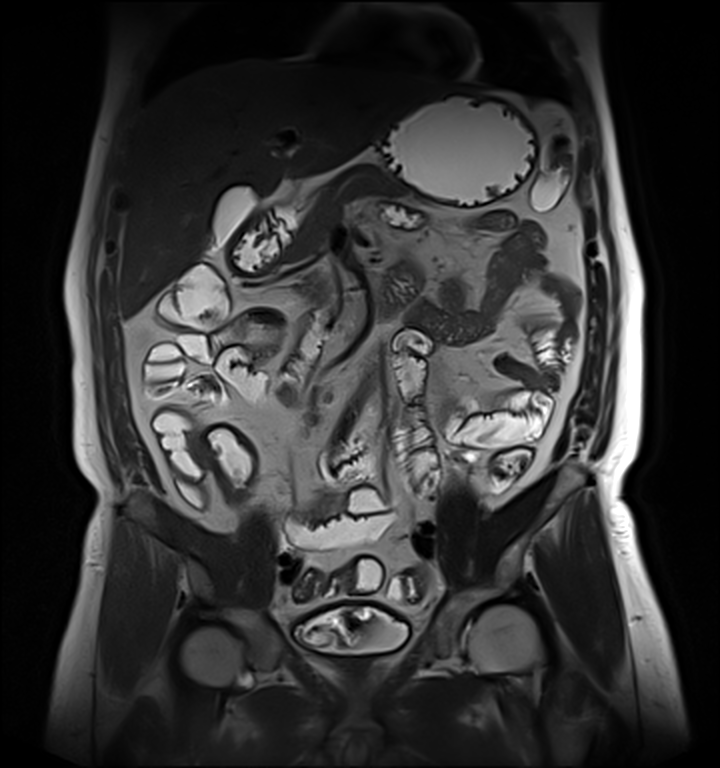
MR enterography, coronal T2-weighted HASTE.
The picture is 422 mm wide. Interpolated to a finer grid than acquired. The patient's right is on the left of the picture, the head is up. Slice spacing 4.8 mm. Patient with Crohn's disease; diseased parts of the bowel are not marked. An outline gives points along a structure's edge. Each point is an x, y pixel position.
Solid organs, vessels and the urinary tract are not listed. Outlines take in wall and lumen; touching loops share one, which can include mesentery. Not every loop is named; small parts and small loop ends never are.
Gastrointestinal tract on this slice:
- Stomach: outline (270, 202) (291, 202) (299, 208) (301, 227) (295, 241) (263, 273) (230, 273) (224, 267) (228, 236) (244, 218); outline (456, 92) (479, 92) (509, 100) (527, 116) (539, 138) (539, 157) (527, 179) (509, 197) (481, 209) (454, 209) (430, 201) (410, 191) (380, 161) (380, 138) (388, 128) (416, 104)
- Duodenum: outline (402, 260) (413, 260) (425, 270) (425, 287) (411, 305) (385, 325) (380, 325) (376, 297) (378, 282) (392, 262) (397, 264)
- Small intestine: outline (266, 302) (283, 306) (291, 316) (291, 327) (281, 340) (279, 353) (263, 368) (268, 384) (282, 365) (300, 314) (323, 310) (327, 316) (323, 353) (315, 360) (297, 399) (285, 407) (274, 405) (271, 399) (244, 399) (229, 383) (227, 395) (231, 399) (225, 405) (210, 405) (188, 395) (182, 386) (210, 368) (194, 365) (178, 343) (178, 336) (215, 334) (244, 308); outline (214, 422) (229, 422) (243, 430) (259, 450) (255, 493) (235, 509) (226, 503) (214, 472) (192, 455) (190, 447) (202, 428); outline (382, 416) (387, 420) (387, 469) (395, 510) (387, 531) (375, 543) (357, 547) (298, 549) (290, 545) (280, 523) (282, 516) (291, 514) (298, 522) (309, 522) (310, 518) (321, 520) (344, 511) (342, 494) (346, 492) (326, 489) (318, 483) (314, 456) (325, 452) (323, 455) (331, 458) (352, 438) (361, 438) (365, 446) (378, 431); outline (380, 198) (417, 206) (427, 212) (429, 219) (415, 231) (388, 227) (376, 215) (376, 200); outline (496, 206) (513, 210) (520, 218) (531, 218) (547, 230) (547, 265) (581, 294) (575, 316) (579, 339) (569, 367) (561, 374) (561, 387) (551, 394) (555, 413) (545, 435) (535, 445) (486, 451) (473, 466) (473, 475) (467, 467) (444, 459) (443, 477) (437, 487) (427, 499) (414, 501) (392, 445) (392, 428) (402, 400) (396, 372) (390, 367) (390, 340) (400, 329) (404, 310) (422, 290) (436, 299) (436, 278) (444, 272) (467, 284) (469, 297) (465, 307) (476, 309) (484, 291) (490, 254) (502, 240) (476, 235) (464, 226), not counting the area inside outline (534, 272) (541, 272) (541, 295) (559, 304) (559, 319) (534, 321) (523, 326) (525, 353) (531, 365) (518, 361) (507, 349) (500, 349) (491, 356) (491, 365) (500, 374) (525, 385) (504, 389) (495, 400) (495, 409) (482, 409) (471, 395) (462, 397) (459, 403) (452, 403) (441, 424) (441, 437) (451, 447) (440, 447) (434, 418) (426, 403) (426, 384) (430, 375) (428, 358) (438, 351) (438, 344) (465, 348) (489, 340) (496, 331) (504, 304) (518, 286) (530, 281)
- Cecum: outline (158, 446) (191, 448) (191, 455) (207, 468) (205, 487) (209, 507) (205, 511) (190, 507) (178, 497)
- Ascending colon: outline (162, 340) (171, 340) (183, 348) (185, 375) (171, 397) (150, 401) (140, 391) (140, 362) (148, 348); outline (162, 402) (187, 406) (197, 416) (201, 431) (191, 445) (170, 447) (156, 443) (148, 422) (154, 408)
- Transverse colon: outline (200, 262) (213, 264) (225, 276) (233, 292) (233, 313) (215, 333) (176, 333) (154, 319) (154, 302) (184, 270); outline (552, 132) (571, 136) (573, 167) (557, 203) (540, 213) (530, 207) (528, 192) (540, 167) (540, 148)
- Sigmoid colon: outline (360, 552) (383, 560) (388, 580) (406, 566) (427, 566) (431, 577) (423, 601) (390, 603) (383, 593) (336, 595) (325, 601) (310, 601) (307, 605) (290, 601) (290, 588) (306, 564) (327, 570); outline (510, 448) (537, 448) (537, 457) (527, 473) (505, 495) (488, 495) (484, 489) (488, 475) (486, 456) (494, 450)